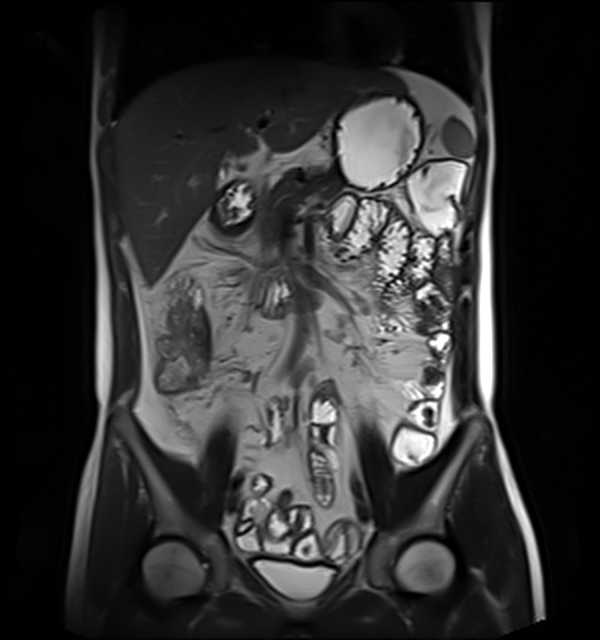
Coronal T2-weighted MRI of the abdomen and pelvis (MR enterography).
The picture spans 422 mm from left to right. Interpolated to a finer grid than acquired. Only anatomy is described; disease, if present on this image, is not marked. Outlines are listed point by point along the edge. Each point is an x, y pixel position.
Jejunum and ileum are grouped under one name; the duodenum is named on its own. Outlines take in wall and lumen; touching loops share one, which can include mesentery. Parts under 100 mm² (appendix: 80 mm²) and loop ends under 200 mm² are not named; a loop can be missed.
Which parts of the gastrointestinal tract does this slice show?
Seen on this image: the stomach on both sides of the midline, the duodenum, the small intestine on both sides of the midline, the cecum on the patient's right, the ascending colon on the patient's right, the transverse colon on the patient's left and the sigmoid colon.
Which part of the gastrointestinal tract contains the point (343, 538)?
Sigmoid colon.
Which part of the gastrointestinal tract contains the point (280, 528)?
Small intestine.
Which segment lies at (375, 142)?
Stomach.
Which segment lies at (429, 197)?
Transverse colon.
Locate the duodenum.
Outline 238,272 245,272 252,282 276,274 287,276 297,294 287,315 273,319 264,317 250,303 248,288 238,283.